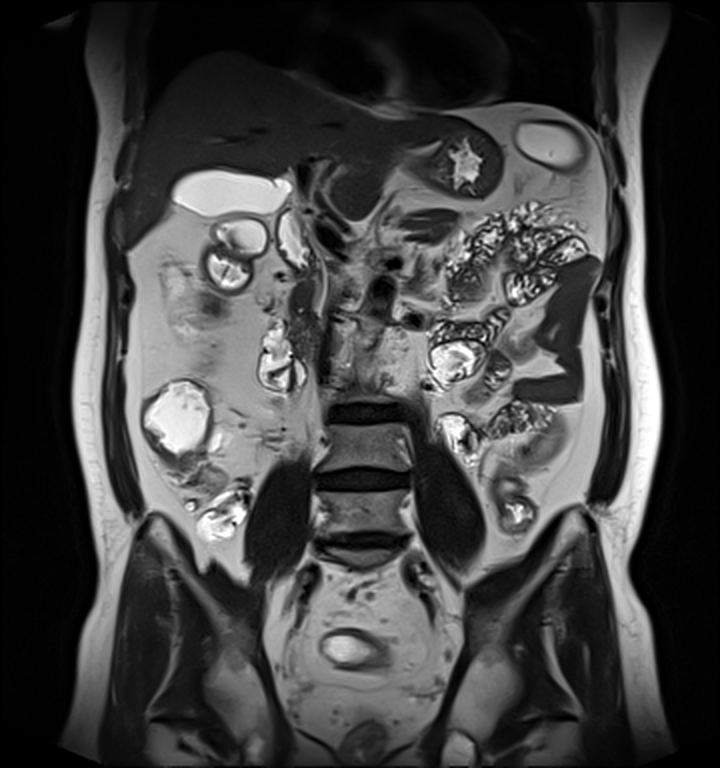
Magnetic resonance enterography at 3 T, coronal T2 HASTE.
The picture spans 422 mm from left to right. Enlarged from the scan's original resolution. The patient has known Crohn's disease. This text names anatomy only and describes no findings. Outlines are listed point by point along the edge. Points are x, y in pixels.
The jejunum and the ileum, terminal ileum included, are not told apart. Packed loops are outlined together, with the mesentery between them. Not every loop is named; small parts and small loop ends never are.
This slice shows the stomach on the patient's left, the duodenum on the patient's right, the small intestine on both sides of the midline, the cecum on the patient's right, the ascending colon on the patient's right, the transverse colon on both sides of the midline, the descending colon on the patient's left, the sigmoid colon and the rectum.
The stomach is seen at outline 450,116 473,120 503,150 501,177 481,197 450,195 426,181 426,164 440,149 450,129.
The duodenum appears in 2 parts: outline 286,204 293,204 303,216 315,252 315,265 307,275 294,273 276,251 274,222; outline 288,306 305,308 319,322 317,343 307,367 296,357 288,337.
The small intestine appears in 3 parts: outline 228,486 239,492 239,499 247,506 247,515 229,539 206,541 196,531 196,520; outline 274,314 281,316 291,351 307,370 305,383 289,397 268,391 256,377 262,336 272,325; outline 528,200 551,204 573,218 589,253 597,260 579,310 583,395 577,403 560,407 559,413 551,416 545,433 534,437 527,447 518,449 524,443 521,435 492,441 481,465 472,469 446,447 434,422 444,412 461,412 474,424 487,422 508,401 512,380 481,403 468,399 477,375 443,391 428,385 428,324 434,304 444,291 444,244 460,226 490,212 507,212, minus the area inside outline 500,256 507,266 501,274 503,303 492,305 477,319 456,317 462,306 484,299 486,272, outline 546,292 551,293 543,304 541,321 519,337 506,333 514,310 533,304 and outline 540,352 551,358 553,371 541,375 518,375 512,379 518,364 527,364.
The cecum lies at outline 202,460 221,470 227,483 219,493 196,507 196,502 190,498 197,498 200,495 198,490 174,485 166,464 193,466.
The ascending colon lies in 2 separate regions: outline 184,376 201,378 207,384 213,406 213,427 205,444 207,455 193,465 162,461 140,427 142,402 166,382; outline 224,212 253,214 267,224 271,234 265,253 253,264 251,283 237,295 214,291 200,269 200,254 212,243 210,230.
The transverse colon appears in 3 parts: outline 166,260 177,260 185,268 187,281 179,295 170,295 160,285 158,270; outline 174,302 193,306 199,328 197,339 182,341 172,333 166,314; outline 524,118 555,118 561,122 563,131 557,139 524,155 510,139 512,128.
The descending colon appears in 2 parts: outline 556,414 563,416 567,430 561,451 521,476 525,482 523,493 501,497 492,495 490,480 496,468 513,462 518,450 527,448 534,438 543,436; outline 562,124 577,128 587,142 587,161 575,175 552,171 522,155 529,156 557,140 564,131.
The sigmoid colon lies in 2 separate regions: outline 336,628 365,630 387,647 380,645 375,650 365,668 367,671 336,669 318,651 320,638; outline 490,494 498,498 523,494 537,506 535,521 523,533 504,533 498,525 498,510.
The rectum occupies outline 368,718 379,720 387,728 389,743 373,765 354,767 340,753 340,742 350,728.